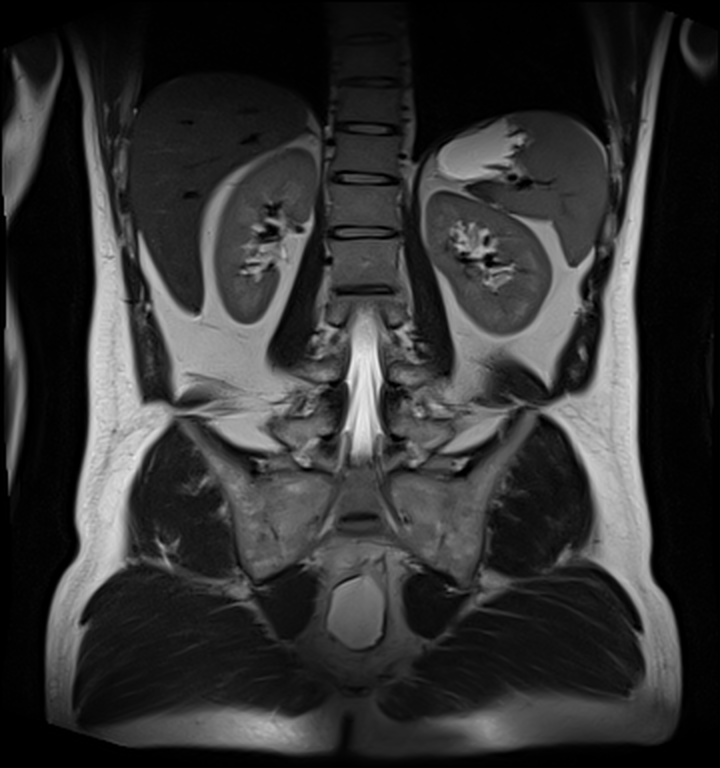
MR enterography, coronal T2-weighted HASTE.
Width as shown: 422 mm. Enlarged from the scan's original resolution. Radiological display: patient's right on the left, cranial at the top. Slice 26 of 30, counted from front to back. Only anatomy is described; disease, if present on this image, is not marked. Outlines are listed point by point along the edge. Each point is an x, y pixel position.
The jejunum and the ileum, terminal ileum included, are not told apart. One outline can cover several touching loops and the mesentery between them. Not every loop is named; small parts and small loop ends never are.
The stomach is seen at outline 496,118 509,118 527,134 513,167 501,177 487,181 452,181 442,177 436,169 438,148 452,136.
The rectum lies at outline 356,572 377,578 387,590 389,602 387,633 383,641 369,651 346,649 334,641 324,627 330,590 342,578.